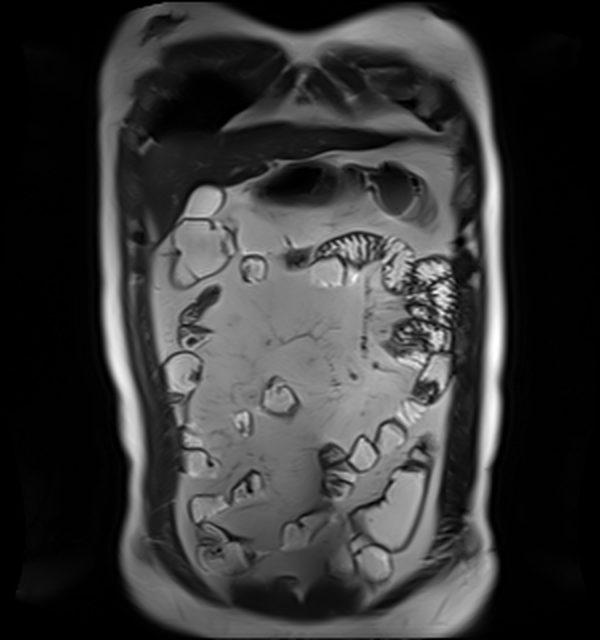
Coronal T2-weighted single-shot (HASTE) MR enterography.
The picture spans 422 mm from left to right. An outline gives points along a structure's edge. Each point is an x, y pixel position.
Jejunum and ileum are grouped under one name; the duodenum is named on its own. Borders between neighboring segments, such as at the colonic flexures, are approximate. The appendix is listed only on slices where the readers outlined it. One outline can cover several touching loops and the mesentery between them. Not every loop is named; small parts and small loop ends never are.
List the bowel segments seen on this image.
The slice passes through the stomach, the small intestine on both sides, the ascending colon on the right side, the transverse colon on both sides, the descending colon on the left side and the sigmoid colon on the left side.
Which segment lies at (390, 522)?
Sigmoid colon.
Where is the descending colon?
Outline (422, 180) (429, 184) (429, 191) (437, 202) (439, 223) (435, 231) (424, 231) (421, 225) (400, 219) (410, 209) (410, 202) (416, 199).
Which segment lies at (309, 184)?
Stomach.